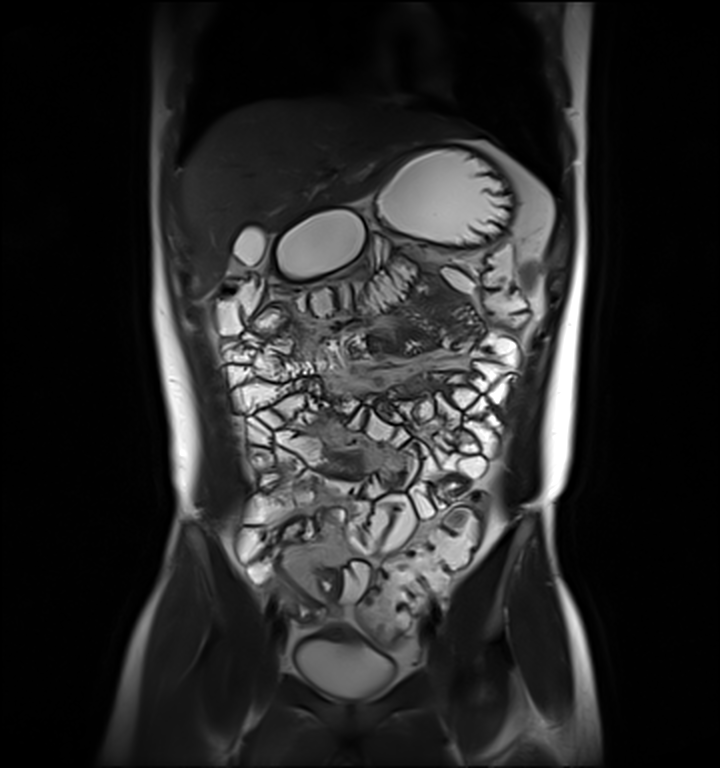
Magnetic resonance enterography at 3 T, coronal T2 HASTE.
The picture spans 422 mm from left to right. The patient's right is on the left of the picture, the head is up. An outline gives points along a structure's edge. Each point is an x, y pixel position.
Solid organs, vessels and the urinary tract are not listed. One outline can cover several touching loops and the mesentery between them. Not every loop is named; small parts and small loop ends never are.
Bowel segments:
- Stomach: outline (334, 206) (349, 206) (363, 216) (369, 237) (361, 255) (347, 267) (307, 283) (290, 283) (278, 277) (270, 267) (270, 252) (278, 234) (304, 216); outline (428, 144) (477, 144) (505, 172) (517, 196) (517, 213) (503, 239) (489, 247) (456, 251) (394, 235) (376, 221) (372, 200) (380, 186) (400, 162)
- Jejunum/ileum: outline (374, 234) (391, 240) (426, 272) (441, 274) (448, 286) (469, 294) (490, 330) (517, 338) (525, 369) (499, 412) (505, 429) (499, 451) (489, 462) (485, 475) (476, 479) (455, 503) (440, 509) (431, 519) (420, 521) (401, 549) (368, 557) (373, 566) (371, 585) (355, 601) (340, 603) (339, 617) (300, 623) (282, 607) (286, 593) (282, 584) (272, 577) (263, 585) (254, 585) (234, 555) (234, 534) (242, 523) (242, 508) (256, 489) (256, 476) (246, 455) (244, 420) (234, 415) (230, 407) (226, 378) (220, 369) (220, 340) (239, 336) (252, 316) (272, 302) (287, 306) (299, 326) (297, 351) (306, 356) (315, 352) (322, 340) (348, 328) (393, 330) (398, 325) (398, 316) (393, 313) (356, 315) (370, 271) (368, 250), not counting the area inside outline (434, 350) (467, 356) (469, 367) (430, 369) (405, 383) (388, 387) (383, 393) (368, 393) (363, 397) (328, 395) (322, 379) (322, 372) (335, 368) (344, 356) (413, 358), outline (322, 420) (337, 420) (350, 432) (391, 446) (401, 456) (401, 467) (380, 467) (362, 475) (359, 453) (328, 453) (324, 440) (308, 431) (310, 426), outline (318, 480) (321, 480) (324, 486) (349, 498) (351, 500) (351, 511) (348, 511) (341, 505) (332, 505) (331, 507) (318, 509) (313, 515) (294, 515) (281, 523) (276, 523) (296, 504) (311, 504) (314, 501) (316, 497) (314, 486) and outline (324, 524) (339, 526) (347, 545) (359, 554) (341, 567) (320, 567) (315, 572) (317, 589) (327, 603) (298, 589) (278, 565) (284, 546) (311, 542)
- Transverse colon: outline (242, 270) (265, 274) (267, 293) (239, 335) (220, 337) (212, 325) (210, 298) (228, 274); outline (340, 280) (363, 280) (363, 291) (351, 319) (316, 319) (300, 313) (290, 301) (296, 288); outline (454, 258) (465, 258) (477, 270) (479, 291) (475, 295) (448, 285) (442, 274) (436, 271) (438, 266)
- Descending colon: outline (506, 240) (515, 242) (521, 293) (531, 310) (527, 325) (515, 333) (494, 327) (480, 305) (480, 260) (490, 248)
- Sigmoid colon: outline (470, 490) (487, 490) (491, 494) (485, 537) (471, 563) (458, 571) (441, 593) (431, 594) (415, 616) (415, 629) (407, 639) (397, 647) (376, 643) (354, 619) (354, 602) (370, 589) (374, 572) (390, 552) (411, 550) (412, 544) (421, 542)